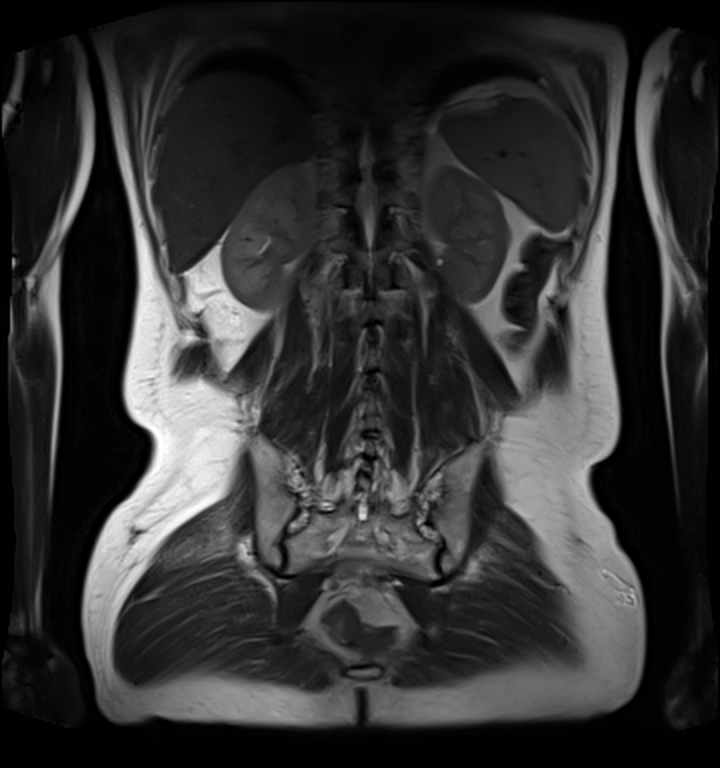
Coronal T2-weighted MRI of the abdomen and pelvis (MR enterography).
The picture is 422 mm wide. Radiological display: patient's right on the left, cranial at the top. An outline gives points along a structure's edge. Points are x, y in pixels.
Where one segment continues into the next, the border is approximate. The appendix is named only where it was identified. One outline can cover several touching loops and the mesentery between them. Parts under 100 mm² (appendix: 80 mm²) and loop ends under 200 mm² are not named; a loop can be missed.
Seen on this image: the stomach to the left of the midline, the ascending colon to the right of the midline, the descending colon to the left of the midline and the rectum.
The stomach occupies outline (476, 84) (485, 84) (489, 88) (481, 103) (469, 107) (454, 107) (450, 103) (456, 92).
The ascending colon occupies outline (194, 270) (207, 272) (231, 296) (235, 313) (245, 324) (245, 331) (237, 341) (224, 343) (206, 329) (204, 314) (194, 291).
Descending colon: outline (534, 234) (545, 234) (550, 240) (555, 240) (561, 246) (561, 255) (535, 296) (537, 325) (529, 345) (517, 353) (506, 353) (500, 347) (500, 334) (506, 328) (524, 328) (517, 323) (508, 323) (502, 317) (504, 288) (516, 274) (528, 269) (520, 259) (520, 246).
The rectum is seen at outline (340, 600) (353, 604) (366, 624) (391, 630) (391, 637) (369, 651) (352, 651) (334, 643) (324, 631) (320, 616).